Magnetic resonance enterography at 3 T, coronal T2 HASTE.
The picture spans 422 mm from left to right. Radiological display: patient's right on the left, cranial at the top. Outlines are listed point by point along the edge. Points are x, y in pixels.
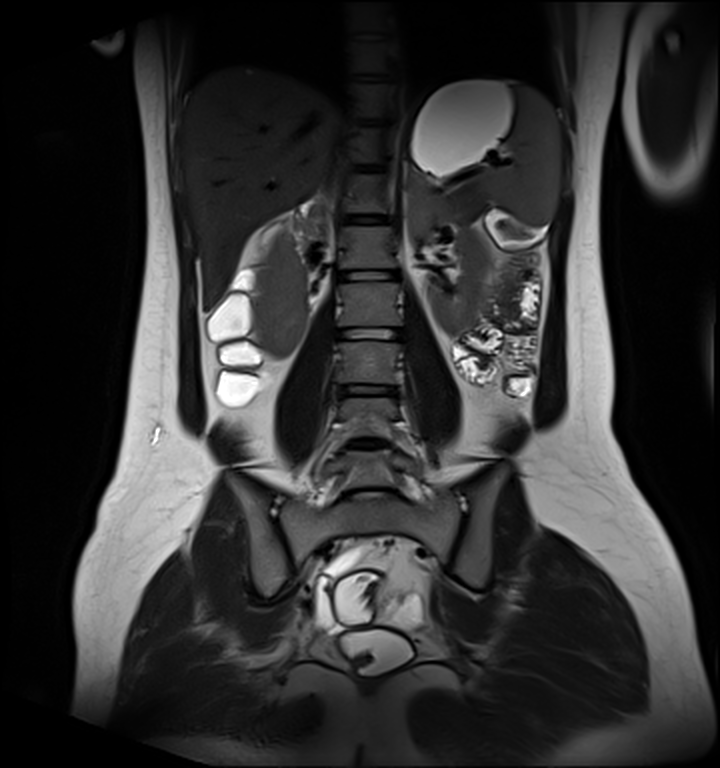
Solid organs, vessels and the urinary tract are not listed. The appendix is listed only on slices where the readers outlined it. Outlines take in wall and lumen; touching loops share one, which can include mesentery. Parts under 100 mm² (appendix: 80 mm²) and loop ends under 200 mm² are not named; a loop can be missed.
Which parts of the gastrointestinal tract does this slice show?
This slice shows the stomach, the duodenum on the patient's right, the small intestine on both sides of the midline, the ascending colon on the patient's right, the descending colon on the patient's left, the sigmoid colon and the rectum.
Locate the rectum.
Outline 366,624 407,634 417,650 415,659 379,677 360,677 336,649 336,636 346,626.
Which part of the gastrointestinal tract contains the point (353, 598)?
Sigmoid colon.
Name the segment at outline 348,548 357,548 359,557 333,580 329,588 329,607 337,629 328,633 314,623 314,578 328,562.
Small intestine.
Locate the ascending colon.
Outline 244,266 251,266 255,274 249,292 253,304 251,339 265,354 261,368 263,387 247,405 230,409 214,395 220,364 214,344 204,333 204,320.